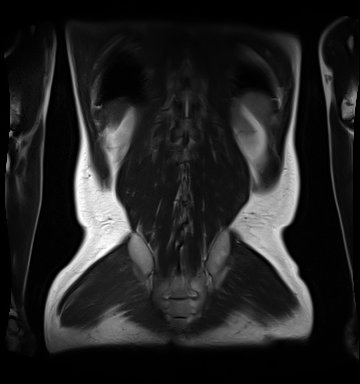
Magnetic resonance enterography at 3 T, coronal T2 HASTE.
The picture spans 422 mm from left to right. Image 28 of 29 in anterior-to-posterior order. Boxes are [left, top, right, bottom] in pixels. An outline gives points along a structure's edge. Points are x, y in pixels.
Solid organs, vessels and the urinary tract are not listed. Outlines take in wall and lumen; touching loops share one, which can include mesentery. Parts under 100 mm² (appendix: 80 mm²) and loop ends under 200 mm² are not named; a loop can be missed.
No stomach, small bowel, colon or rectum is identified on this slice.